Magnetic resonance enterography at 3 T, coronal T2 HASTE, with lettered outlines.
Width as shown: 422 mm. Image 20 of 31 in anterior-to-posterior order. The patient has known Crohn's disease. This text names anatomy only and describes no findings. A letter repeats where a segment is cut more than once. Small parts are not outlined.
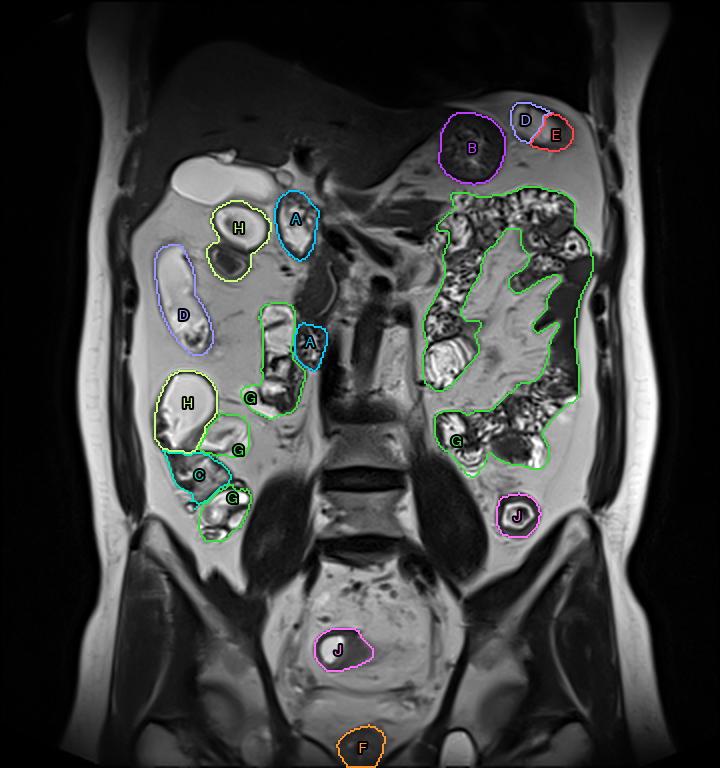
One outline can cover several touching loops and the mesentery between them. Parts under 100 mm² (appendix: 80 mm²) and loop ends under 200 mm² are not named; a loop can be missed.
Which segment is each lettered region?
A: duodenum
B: stomach
C: cecum
D: transverse colon
E: descending colon
F: rectum
G: small intestine (jejunum and ileum)
H: ascending colon
J: sigmoid colon